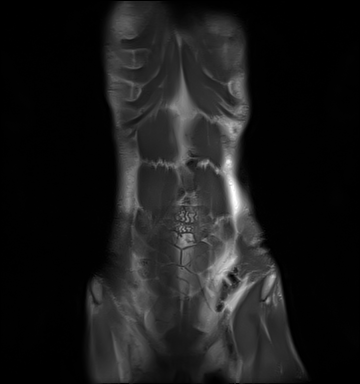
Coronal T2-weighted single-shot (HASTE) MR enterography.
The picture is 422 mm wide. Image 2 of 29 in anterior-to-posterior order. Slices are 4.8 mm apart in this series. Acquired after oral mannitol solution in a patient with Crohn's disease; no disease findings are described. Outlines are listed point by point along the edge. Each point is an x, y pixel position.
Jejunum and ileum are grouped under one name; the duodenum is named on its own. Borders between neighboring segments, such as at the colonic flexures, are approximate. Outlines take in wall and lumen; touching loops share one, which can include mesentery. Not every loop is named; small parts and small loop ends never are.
The slice passes through the small bowel and the sigmoid colon on the patient's left.
The small bowel occupies outline 182,207 201,208 198,223 194,229 196,243 190,262 193,278 186,291 180,288 180,279 178,276 179,251 172,242 175,217.
The sigmoid colon is seen at outline 234,268 236,268 236,276 239,280 239,284 236,289 230,292 225,298 223,309 217,312 214,307 219,298 218,292 221,286 221,282 222,280 228,281 227,273 232,271.